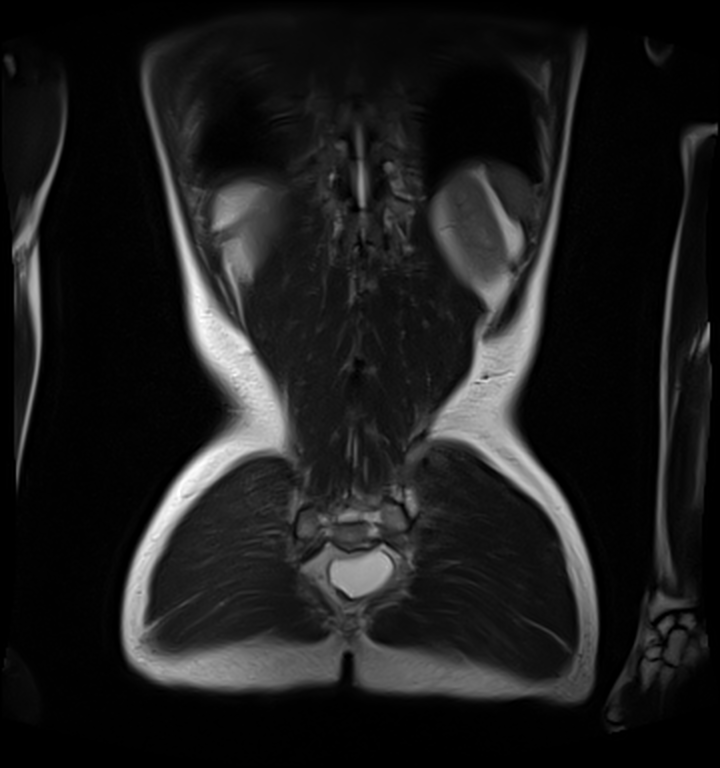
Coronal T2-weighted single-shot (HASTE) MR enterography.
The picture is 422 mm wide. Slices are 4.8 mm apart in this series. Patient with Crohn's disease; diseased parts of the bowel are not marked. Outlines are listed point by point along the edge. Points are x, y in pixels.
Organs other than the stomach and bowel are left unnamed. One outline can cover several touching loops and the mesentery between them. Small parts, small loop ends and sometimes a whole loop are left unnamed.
{"rectum": "outline 376,546 387,550 395,560 393,579 381,591 361,601 342,599 326,579 328,562 334,556"}